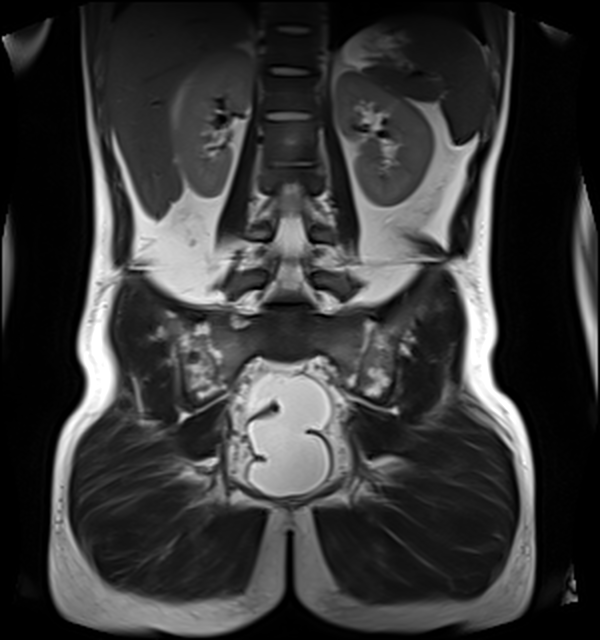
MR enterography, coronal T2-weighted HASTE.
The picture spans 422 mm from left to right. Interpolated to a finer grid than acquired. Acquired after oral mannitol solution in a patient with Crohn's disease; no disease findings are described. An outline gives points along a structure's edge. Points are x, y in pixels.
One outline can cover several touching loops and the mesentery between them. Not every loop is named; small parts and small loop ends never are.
This slice shows the stomach on the left side, the sigmoid colon and the rectum.
Gastrointestinal tract on this slice:
- Stomach: outline 374,24 385,24 399,32 401,45 397,57 367,69 346,65 340,57 344,42 358,30
- Sigmoid colon: outline 266,372 271,372 273,376 273,407 248,413 244,411 244,394
- Rectum: outline 272,372 307,374 315,378 333,400 333,417 325,432 333,448 333,473 319,489 303,497 270,499 244,479 246,464 252,457 244,435 244,424 260,410 274,407